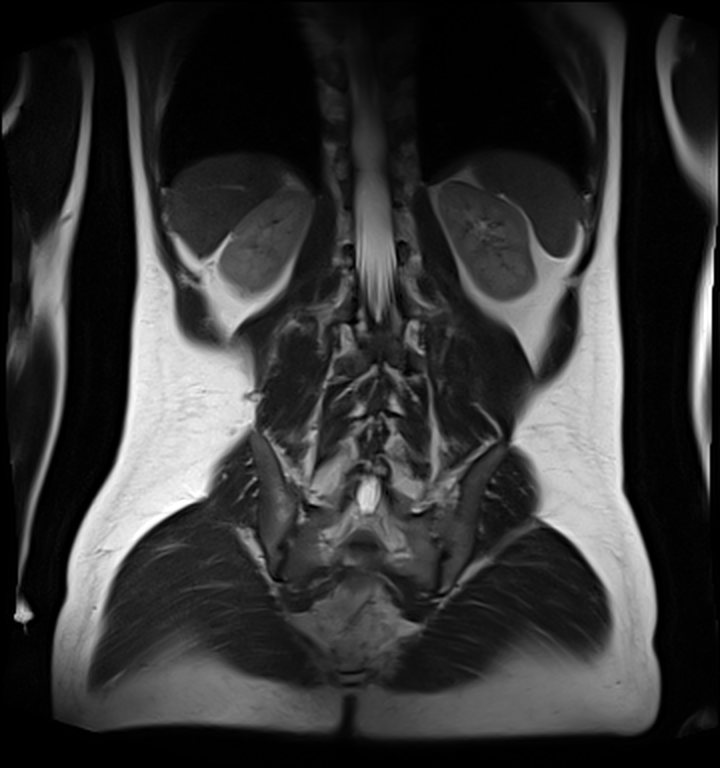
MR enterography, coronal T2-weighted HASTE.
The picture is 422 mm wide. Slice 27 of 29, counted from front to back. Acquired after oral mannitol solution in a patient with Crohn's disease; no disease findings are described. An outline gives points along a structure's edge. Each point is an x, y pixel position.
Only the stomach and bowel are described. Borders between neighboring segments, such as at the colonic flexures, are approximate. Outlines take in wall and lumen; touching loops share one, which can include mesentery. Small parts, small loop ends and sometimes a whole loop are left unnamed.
No stomach, small bowel, colon or rectum is identified on this slice.